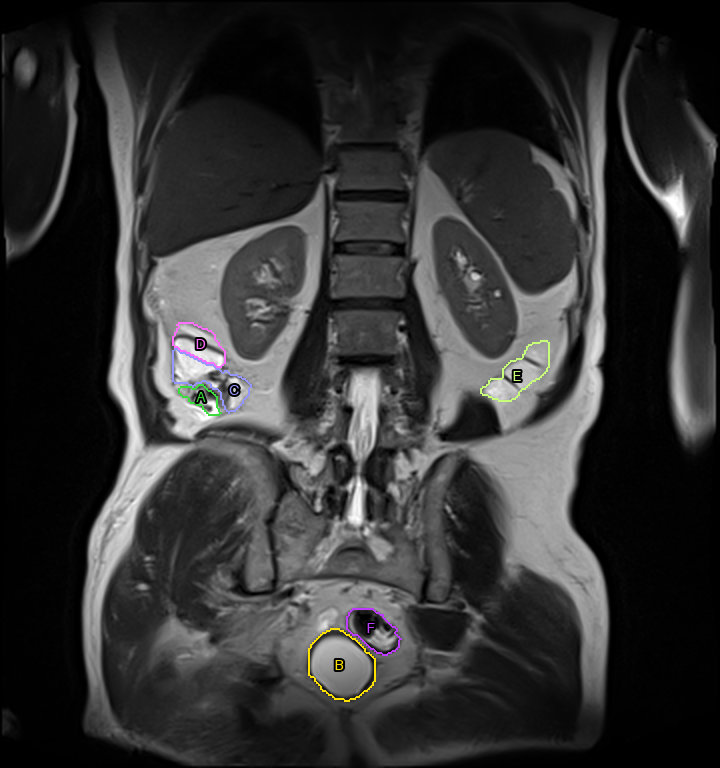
Coronal T2-weighted single-shot (HASTE) MR enterography, with lettered outlines.
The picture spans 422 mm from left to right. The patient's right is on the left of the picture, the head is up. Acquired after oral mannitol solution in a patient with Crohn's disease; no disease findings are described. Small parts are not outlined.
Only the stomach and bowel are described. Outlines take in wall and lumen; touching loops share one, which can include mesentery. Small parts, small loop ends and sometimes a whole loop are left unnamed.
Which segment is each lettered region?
A: small intestine (jejunum and ileum)
B: rectum
C: cecum
D: ascending colon
E: descending colon
F: sigmoid colon